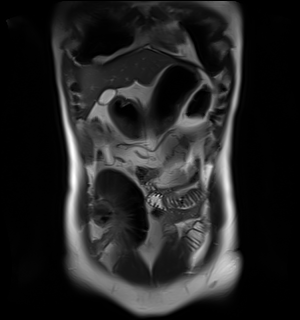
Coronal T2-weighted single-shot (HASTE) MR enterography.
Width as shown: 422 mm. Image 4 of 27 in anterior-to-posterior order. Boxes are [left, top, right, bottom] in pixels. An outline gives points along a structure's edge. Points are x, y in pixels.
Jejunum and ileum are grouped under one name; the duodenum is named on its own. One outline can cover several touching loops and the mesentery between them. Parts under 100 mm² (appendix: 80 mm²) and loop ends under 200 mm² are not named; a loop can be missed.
This slice shows the stomach on both sides, the small bowel on both sides and the transverse colon.
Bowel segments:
- Stomach: outline 174,64 180,64 195,69 201,78 199,84 183,104 177,119 162,132 157,133 151,127 145,126 145,135 143,137 138,139 128,137 111,119 108,111 109,103 116,96 122,96 132,100 138,106 145,109 151,103 153,91 159,78 168,67
- Small bowel: box [92, 168, 205, 253]
- Transverse colon: box [135, 166, 161, 184]; box [185, 84, 211, 118]